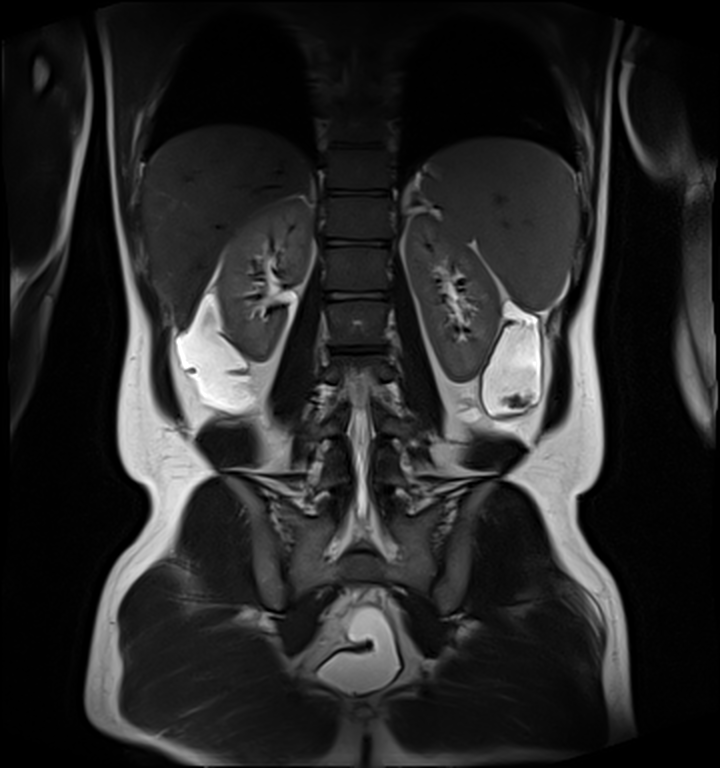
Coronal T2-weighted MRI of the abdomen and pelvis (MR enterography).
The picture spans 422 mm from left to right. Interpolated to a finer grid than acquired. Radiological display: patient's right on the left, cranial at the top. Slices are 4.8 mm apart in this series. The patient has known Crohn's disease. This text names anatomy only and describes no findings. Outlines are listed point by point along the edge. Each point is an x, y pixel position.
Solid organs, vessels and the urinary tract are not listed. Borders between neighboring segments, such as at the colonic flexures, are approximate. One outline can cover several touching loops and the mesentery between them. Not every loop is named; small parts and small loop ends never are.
This slice shows the ascending colon on the right side, the descending colon on the left side and the rectum.
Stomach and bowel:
- Ascending colon: outline (206, 292) (215, 294) (225, 337) (249, 362) (255, 405) (241, 417) (224, 417) (204, 407) (176, 359) (174, 336) (190, 325)
- Descending colon: outline (504, 300) (541, 318) (543, 393) (533, 409) (500, 429) (480, 407) (478, 378) (502, 327)
- Rectum: outline (362, 602) (377, 604) (391, 616) (405, 667) (383, 691) (367, 697) (346, 697) (324, 687) (314, 677) (314, 668) (330, 652) (348, 645) (342, 633) (342, 614) (348, 606)